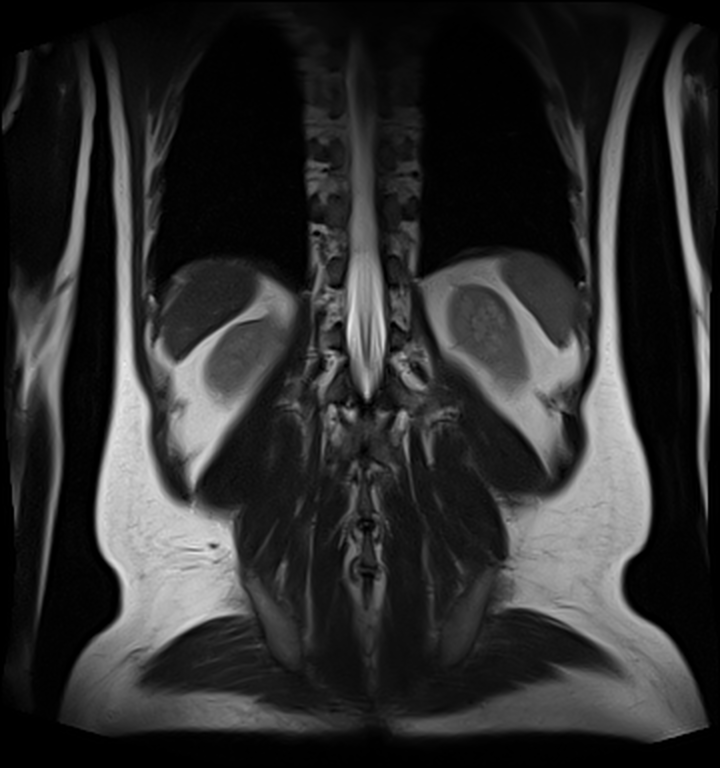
MR enterography, coronal T2-weighted HASTE.
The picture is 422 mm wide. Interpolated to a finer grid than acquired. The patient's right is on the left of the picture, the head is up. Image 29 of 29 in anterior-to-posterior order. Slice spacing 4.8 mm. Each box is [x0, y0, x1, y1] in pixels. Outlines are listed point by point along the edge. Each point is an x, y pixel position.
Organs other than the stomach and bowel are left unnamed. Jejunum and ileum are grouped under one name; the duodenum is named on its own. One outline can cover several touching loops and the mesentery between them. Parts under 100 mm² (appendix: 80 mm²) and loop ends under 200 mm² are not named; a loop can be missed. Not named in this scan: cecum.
None of the segments from stomach to rectum is seen here.